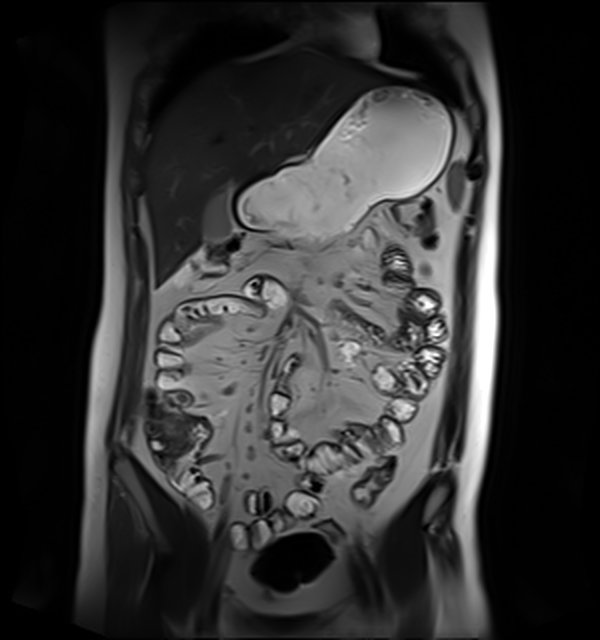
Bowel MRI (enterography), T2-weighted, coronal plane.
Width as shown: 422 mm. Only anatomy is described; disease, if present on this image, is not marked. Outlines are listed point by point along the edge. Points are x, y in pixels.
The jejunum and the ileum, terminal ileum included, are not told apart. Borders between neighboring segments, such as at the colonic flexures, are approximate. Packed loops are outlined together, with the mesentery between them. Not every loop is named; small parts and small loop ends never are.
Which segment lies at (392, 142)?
Stomach.
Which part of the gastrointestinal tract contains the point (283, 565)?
Sigmoid colon.
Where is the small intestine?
Outline 254,274 269,274 277,278 289,290 289,303 279,309 270,309 263,317 224,313 217,321 198,323 203,337 179,350 189,366 189,371 179,382 187,391 168,391 160,399 162,392 154,385 156,366 152,357 158,324 182,300 237,294 242,284; outline 188,412 205,416 213,426 213,435 203,450 203,455 209,457 201,464 201,471 211,480 215,492 215,503 207,511 198,509 178,493 168,483 162,471 164,464 175,460 178,454 188,449 188,442 184,439 188,433 188,424 178,417; outline 390,246 399,246 409,256 413,268 411,277 416,286 433,288 441,296 447,339 443,346 445,361 439,375 419,402 415,417 403,424 405,441 399,447 383,455 366,457 353,467 328,475 319,494 321,505 311,519 298,519 289,529 276,533 259,551 236,551 226,535 228,526 232,522 249,524 254,519 244,509 244,494 248,490 265,488 269,490 273,503 279,506 286,494 296,487 296,478 302,473 293,463 280,461 264,437 270,421 268,396 274,389 276,374 288,356 297,354 301,363 287,380 291,405 283,417 308,446 324,440 337,442 338,432 350,422 373,424 384,413 390,398 374,387 370,374 374,366 385,364 393,368 410,354 374,345 342,317 340,310 345,308 381,326 386,334 393,334 398,329 398,308 406,290 386,287 382,283 380,267 380,256.
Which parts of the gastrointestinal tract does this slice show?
This slice shows the stomach on both sides, the small intestine on both sides, the cecum on the right side, the ascending colon on the right side, the transverse colon on both sides, the descending colon on the left side and the sigmoid colon.